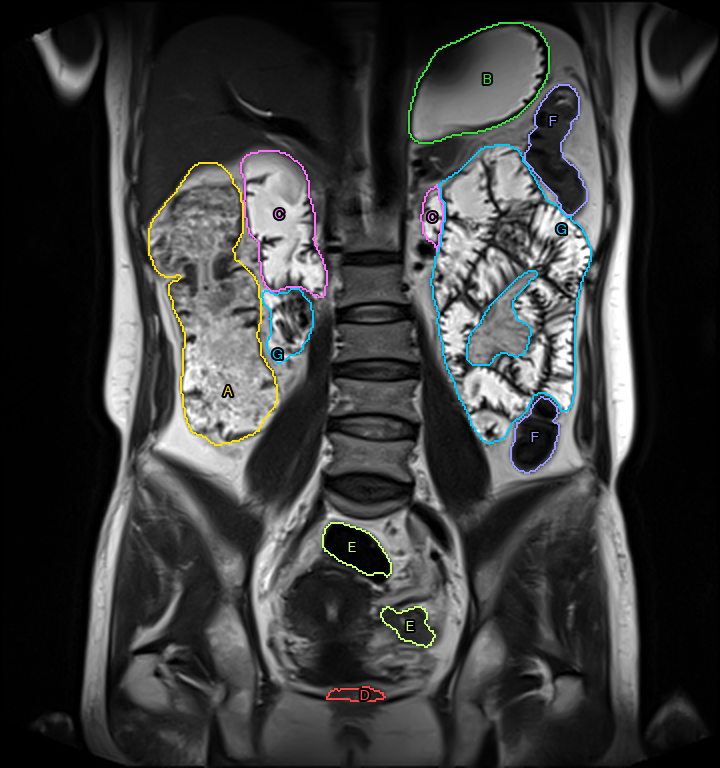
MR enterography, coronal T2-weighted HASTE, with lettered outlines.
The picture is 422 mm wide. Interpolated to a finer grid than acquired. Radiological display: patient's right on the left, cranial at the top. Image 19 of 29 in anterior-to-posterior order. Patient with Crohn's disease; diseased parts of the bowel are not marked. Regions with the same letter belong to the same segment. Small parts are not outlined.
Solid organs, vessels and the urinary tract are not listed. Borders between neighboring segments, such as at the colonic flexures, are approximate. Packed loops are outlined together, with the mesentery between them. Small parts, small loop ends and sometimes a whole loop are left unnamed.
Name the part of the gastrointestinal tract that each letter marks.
A: ascending colon
B: stomach
C: duodenum
D: rectum
E: sigmoid colon
F: descending colon
G: jejunum/ileum